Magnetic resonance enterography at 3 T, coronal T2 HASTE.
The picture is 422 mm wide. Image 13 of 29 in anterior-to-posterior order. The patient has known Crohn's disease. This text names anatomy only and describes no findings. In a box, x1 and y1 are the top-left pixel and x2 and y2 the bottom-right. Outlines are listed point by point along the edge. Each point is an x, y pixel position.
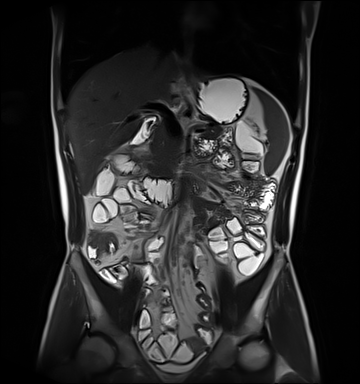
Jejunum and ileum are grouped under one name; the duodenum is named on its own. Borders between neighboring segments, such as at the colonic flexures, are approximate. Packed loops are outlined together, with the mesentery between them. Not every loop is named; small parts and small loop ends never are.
The stomach is seen at box x1=194 y1=76 x2=249 y2=124.
The duodenum lies in 3 separate regions: outline 123,151 141,164 151,175 176,181 175,191 177,197 172,206 162,208 151,202 135,179 117,173 110,160 115,153; outline 148,115 156,115 158,118 151,136 143,144 125,149 128,147 129,141 137,131 143,118; box x1=193 y1=136 x2=215 y2=157.
Small intestine, 7 separate parts: outline 130,179 136,182 143,194 152,203 149,209 154,216 153,220 148,225 129,232 125,230 118,215 106,223 94,222 91,218 91,213 95,204 102,198 109,196 115,186 123,186; box x1=98 y1=258 x2=130 y2=284; box x1=99 y1=232 x2=118 y2=254; outline 155,235 163,236 164,242 159,250 159,256 152,263 159,283 152,288 152,293 145,300 145,307 151,317 151,333 156,338 163,330 160,321 161,296 159,290 162,286 166,286 170,292 178,321 177,334 179,339 198,340 200,338 208,345 204,345 200,341 194,344 192,346 196,351 196,355 190,362 185,364 172,361 157,363 150,360 141,349 136,337 138,317 145,299 141,274 134,268 134,266 147,260 144,242; outline 189,242 192,242 195,245 204,249 200,255 195,256 195,264 199,269 196,280 192,280 193,269 188,253 191,250 192,245; outline 257,174 271,177 276,181 274,202 264,221 266,230 264,239 265,249 259,250 255,248 245,238 245,228 241,217 235,212 234,215 229,217 222,224 222,228 228,238 228,256 226,262 220,262 210,252 206,237 198,238 196,235 193,228 193,218 196,215 194,202 197,198 212,202 223,201 225,205 233,211 235,206 238,205 241,200 230,193 224,185 233,180 249,180; box x1=207 y1=130 x2=235 y2=171.
The cecum is seen at box x1=86 y1=230 x2=101 y2=267.
The transverse colon is seen at box x1=95 y1=163 x2=116 y2=196.
The descending colon lies in 2 separate regions: outline 233,216 236,216 243,226 243,239 255,250 264,253 264,258 259,267 249,276 242,275 237,270 237,261 232,252 234,242 225,227 225,222; box x1=234 y1=120 x2=264 y2=179.
The sigmoid colon occupies outline 198,281 203,282 203,287 206,290 211,303 211,308 207,311 212,316 213,341 210,344 207,344 192,329 192,326 195,323 200,322 196,318 196,315 200,311 207,310 201,307 195,299 200,293 200,290 195,286.